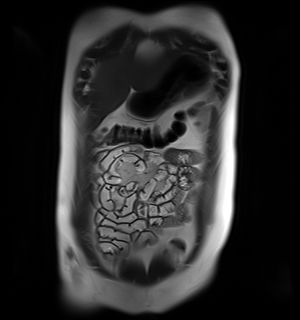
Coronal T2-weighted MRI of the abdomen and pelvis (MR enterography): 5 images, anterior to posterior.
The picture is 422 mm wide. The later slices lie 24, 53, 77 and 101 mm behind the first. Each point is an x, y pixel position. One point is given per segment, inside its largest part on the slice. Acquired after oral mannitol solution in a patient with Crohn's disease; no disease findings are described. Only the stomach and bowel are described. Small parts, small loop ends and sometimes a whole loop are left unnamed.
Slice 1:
Stomach (188, 76), small bowel (108, 162), transverse colon (148, 138), sigmoid colon (180, 246).
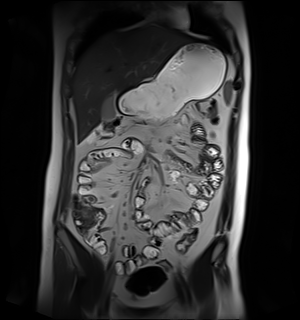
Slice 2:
Stomach (196, 71), small bowel (214, 177), cecum (82, 217), ascending colon (88, 201), transverse colon (199, 110), descending colon (213, 118), sigmoid colon (141, 282).
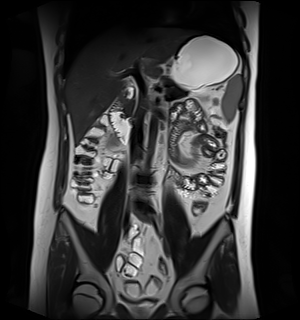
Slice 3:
Stomach (204, 61), duodenum (121, 124), small bowel (210, 188), ascending colon (85, 151), descending colon (216, 120), sigmoid colon (133, 288).
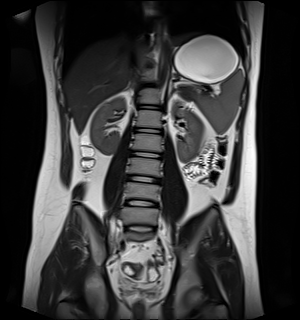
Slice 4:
Stomach (209, 59), small bowel (195, 168), ascending colon (87, 161), descending colon (222, 142), sigmoid colon (153, 274), rectum (138, 306).
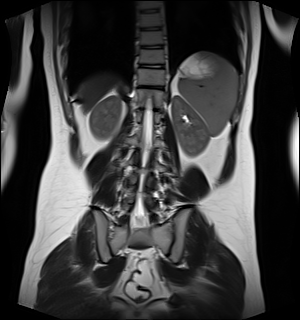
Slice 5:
Stomach (195, 66), sigmoid colon (143, 264), rectum (137, 288).
Summary: stomach (slices 1, 2, 3, 4 and 5); duodenum (slice 3); small bowel (slices 1, 2, 3 and 4); cecum (slice 2); ascending colon (slices 2, 3 and 4); transverse colon (slices 1 and 2); descending colon (slices 2, 3 and 4); sigmoid colon (slices 1, 2, 3, 4 and 5); rectum (slices 4 and 5).